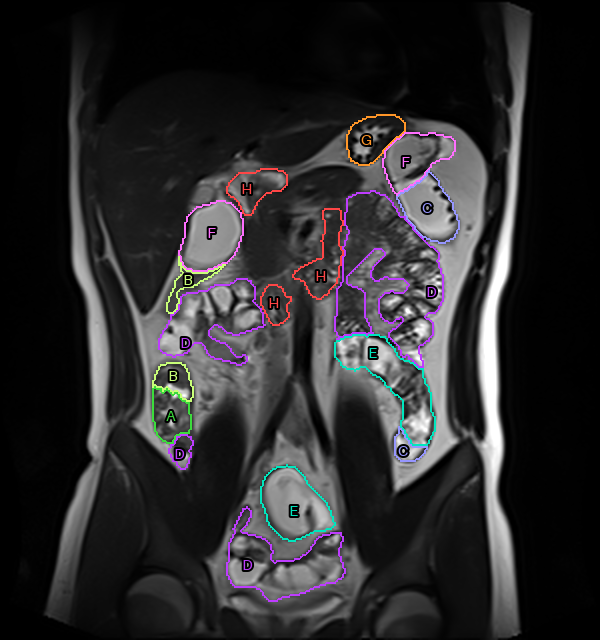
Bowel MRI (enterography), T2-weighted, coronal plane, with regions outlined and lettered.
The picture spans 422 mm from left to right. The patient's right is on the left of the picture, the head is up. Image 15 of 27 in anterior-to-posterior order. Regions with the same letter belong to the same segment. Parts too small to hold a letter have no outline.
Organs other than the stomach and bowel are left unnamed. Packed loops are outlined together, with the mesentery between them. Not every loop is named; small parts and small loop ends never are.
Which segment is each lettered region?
A: cecum
B: ascending colon
C: descending colon
D: small intestine (jejunum and ileum)
E: sigmoid colon
F: transverse colon
G: stomach
H: duodenum